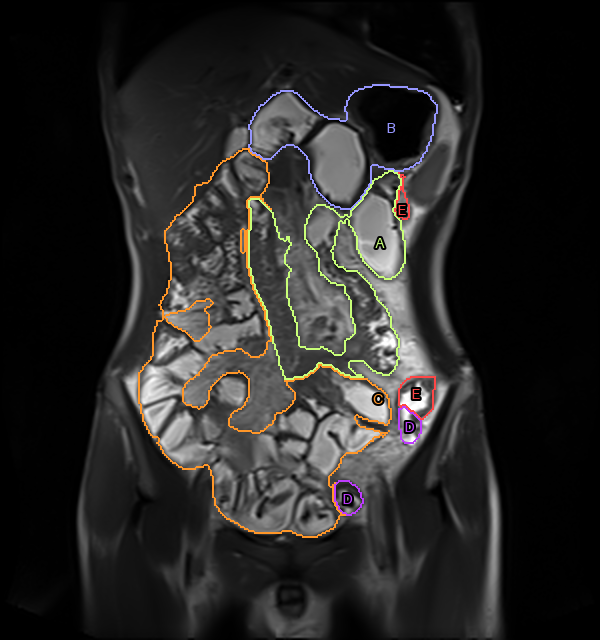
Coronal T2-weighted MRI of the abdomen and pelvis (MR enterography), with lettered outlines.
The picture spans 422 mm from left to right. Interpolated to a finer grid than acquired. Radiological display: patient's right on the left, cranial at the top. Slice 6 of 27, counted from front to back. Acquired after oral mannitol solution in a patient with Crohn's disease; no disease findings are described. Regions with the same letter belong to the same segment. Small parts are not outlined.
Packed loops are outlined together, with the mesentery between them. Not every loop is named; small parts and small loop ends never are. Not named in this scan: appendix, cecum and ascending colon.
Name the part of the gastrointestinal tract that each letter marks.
A: transverse colon
B: stomach
C: jejunum/ileum
D: sigmoid colon
E: descending colon